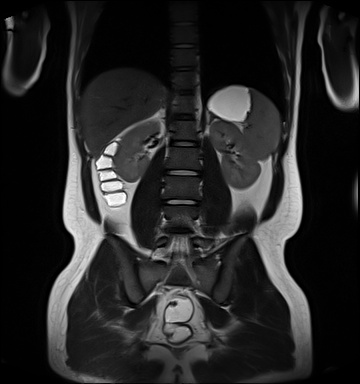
Coronal T2-weighted MRI of the abdomen and pelvis (MR enterography).
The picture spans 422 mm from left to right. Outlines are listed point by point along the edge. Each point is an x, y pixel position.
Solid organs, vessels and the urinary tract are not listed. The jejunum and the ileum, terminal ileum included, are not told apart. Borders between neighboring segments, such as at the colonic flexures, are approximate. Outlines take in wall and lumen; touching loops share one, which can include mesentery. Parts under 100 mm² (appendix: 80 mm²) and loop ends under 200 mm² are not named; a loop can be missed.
This slice shows the stomach on the left side, the ascending colon on the right side, the sigmoid colon and the rectum.
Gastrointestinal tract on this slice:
- Stomach: outline 231,84 246,86 251,95 251,109 245,120 241,122 221,119 207,108 207,101 210,95 218,89
- Ascending colon: outline 115,138 118,140 117,149 112,157 113,169 123,184 127,198 124,204 112,208 106,203 100,190 95,160 108,143
- Sigmoid colon: outline 175,293 186,295 190,298 187,297 184,300 178,302 169,301 171,295
- Rectum: outline 187,298 191,299 194,306 193,315 187,323 191,327 193,334 180,344 172,344 167,341 162,332 163,311 169,302 178,303